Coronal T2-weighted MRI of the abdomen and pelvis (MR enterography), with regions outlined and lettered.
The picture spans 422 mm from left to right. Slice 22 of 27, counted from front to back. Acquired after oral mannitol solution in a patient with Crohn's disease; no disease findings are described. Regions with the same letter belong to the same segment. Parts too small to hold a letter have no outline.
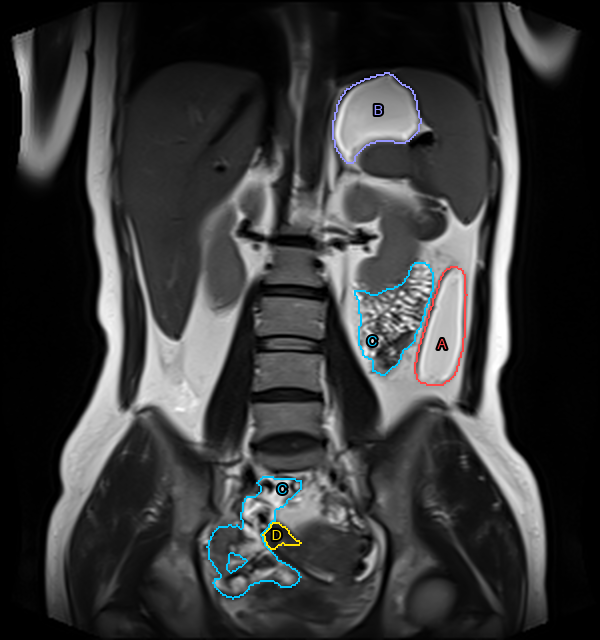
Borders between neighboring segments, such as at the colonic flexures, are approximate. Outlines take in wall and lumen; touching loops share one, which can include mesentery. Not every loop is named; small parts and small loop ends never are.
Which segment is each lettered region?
A: descending colon
B: stomach
C: small bowel
D: sigmoid colon